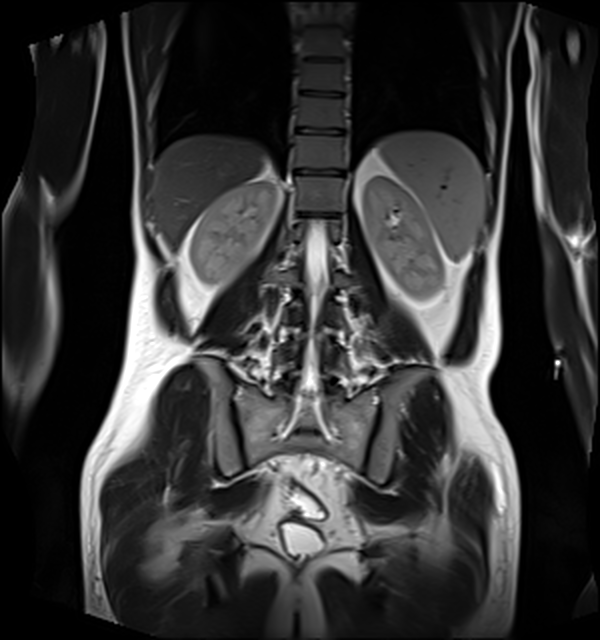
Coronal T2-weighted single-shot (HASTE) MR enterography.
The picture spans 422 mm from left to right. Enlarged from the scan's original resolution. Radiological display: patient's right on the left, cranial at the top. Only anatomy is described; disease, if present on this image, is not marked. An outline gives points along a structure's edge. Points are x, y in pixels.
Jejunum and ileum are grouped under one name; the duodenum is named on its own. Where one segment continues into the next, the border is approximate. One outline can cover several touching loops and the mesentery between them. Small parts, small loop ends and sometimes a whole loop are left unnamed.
This slice shows the rectum.
The rectum is seen at outline 282,474 291,474 296,482 317,494 329,510 329,517 317,524 327,540 325,553 305,565 290,563 280,547 276,522 290,511 284,507 278,485.